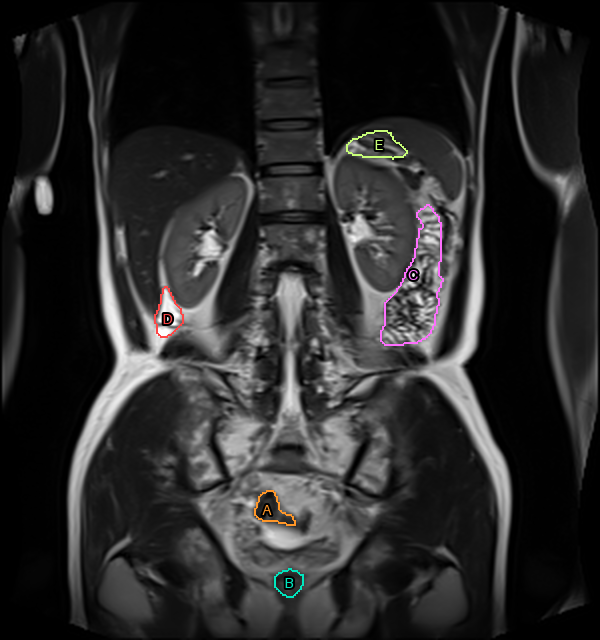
Coronal T2-weighted MRI of the abdomen and pelvis (MR enterography), with lettered outlines.
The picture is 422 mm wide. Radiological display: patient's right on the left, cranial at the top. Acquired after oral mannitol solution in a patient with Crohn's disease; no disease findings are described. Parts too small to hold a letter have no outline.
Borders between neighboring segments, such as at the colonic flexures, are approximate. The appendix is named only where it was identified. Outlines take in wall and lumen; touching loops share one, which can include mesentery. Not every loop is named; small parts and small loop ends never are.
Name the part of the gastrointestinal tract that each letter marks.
A: sigmoid colon
B: rectum
C: small intestine
D: ascending colon
E: stomach